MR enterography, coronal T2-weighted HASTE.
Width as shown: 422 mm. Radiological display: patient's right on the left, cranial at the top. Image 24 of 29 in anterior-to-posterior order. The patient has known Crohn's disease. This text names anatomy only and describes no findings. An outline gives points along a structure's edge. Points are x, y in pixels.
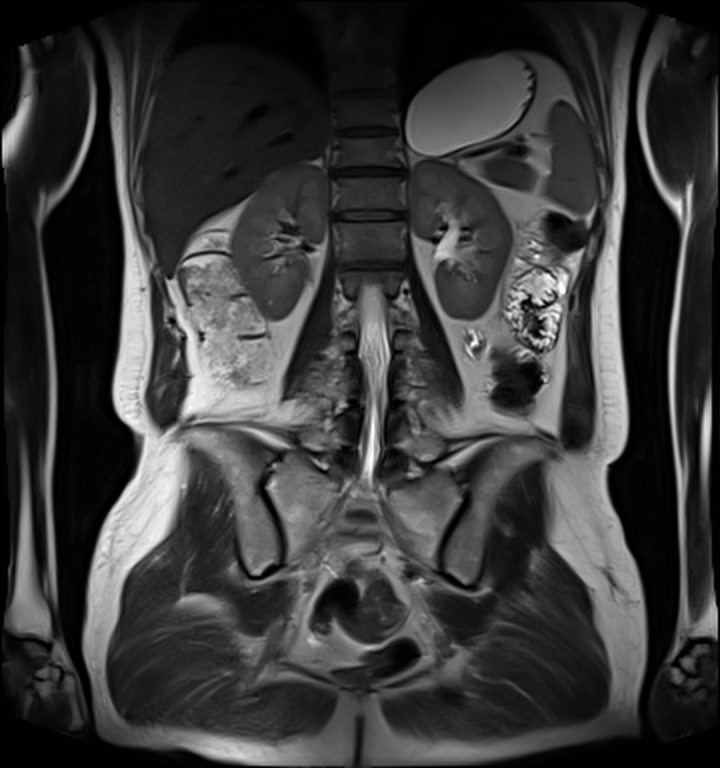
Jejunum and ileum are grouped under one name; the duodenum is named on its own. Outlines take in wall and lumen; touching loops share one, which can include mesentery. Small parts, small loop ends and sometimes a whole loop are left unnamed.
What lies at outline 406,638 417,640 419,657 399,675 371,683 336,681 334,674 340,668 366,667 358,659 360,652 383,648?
Rectum.
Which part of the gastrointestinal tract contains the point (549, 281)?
Small intestine.
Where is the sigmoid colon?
Outline 352,560 377,570 378,574 389,576 389,589 378,591 373,597 364,595 368,589 366,582 361,579 350,581 344,575 346,564.
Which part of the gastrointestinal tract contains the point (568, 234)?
Descending colon.
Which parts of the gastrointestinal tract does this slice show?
The slice passes through the stomach on the patient's left, the small intestine on the patient's left, the ascending colon on the patient's right, the descending colon on the patient's left, the sigmoid colon and the rectum.